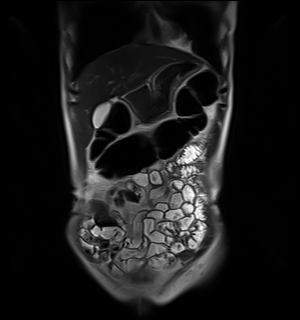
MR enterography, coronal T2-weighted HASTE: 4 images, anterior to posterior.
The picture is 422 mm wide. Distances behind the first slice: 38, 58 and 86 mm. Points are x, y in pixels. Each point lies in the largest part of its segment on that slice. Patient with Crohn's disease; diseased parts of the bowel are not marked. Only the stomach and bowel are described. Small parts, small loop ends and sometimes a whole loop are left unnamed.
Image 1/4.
Stomach (151, 101), small intestine (jejunum and ileum) (191, 194), transverse colon (113, 160), sigmoid colon (187, 254).
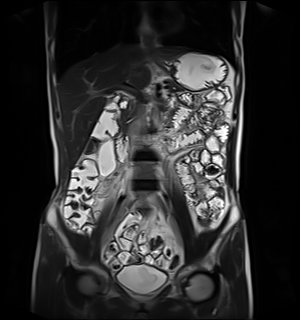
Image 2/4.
Stomach (195, 72), duodenum (121, 141), small intestine (jejunum and ileum) (224, 130), cecum (76, 214), ascending colon (84, 180), transverse colon (105, 156), descending colon (226, 89), sigmoid colon (156, 242).
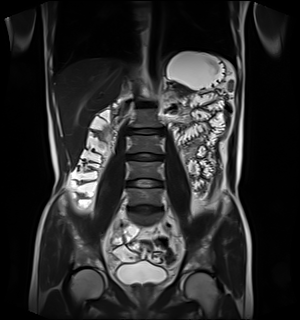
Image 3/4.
Stomach (199, 71), duodenum (115, 106), small intestine (jejunum and ileum) (220, 116), cecum (84, 203), ascending colon (83, 178), descending colon (217, 182), sigmoid colon (162, 242).
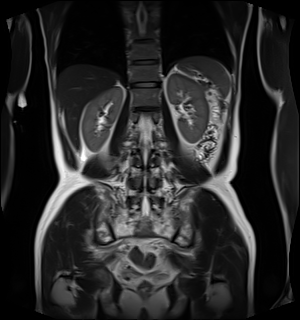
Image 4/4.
Small intestine (jejunum and ileum) (198, 152), sigmoid colon (136, 256), rectum (145, 287).
In order along the tract: stomach on images 1, 2 and 3; duodenum on images 2 and 3; small intestine (jejunum and ileum) on images 1, 2, 3 and 4; cecum on images 2 and 3; ascending colon on images 2 and 3; transverse colon on images 1 and 2; descending colon on images 2 and 3; sigmoid colon on images 1, 2, 3 and 4; rectum on image 4.